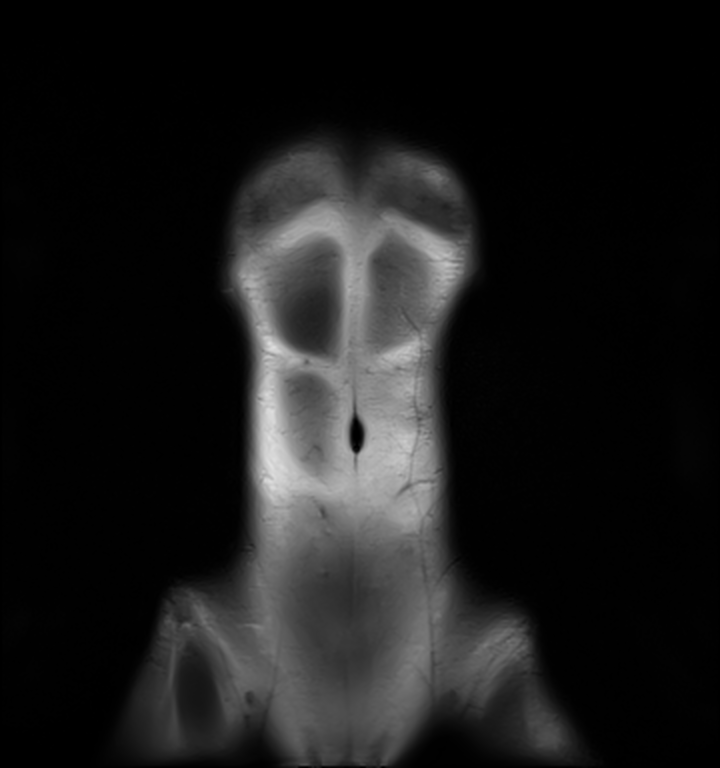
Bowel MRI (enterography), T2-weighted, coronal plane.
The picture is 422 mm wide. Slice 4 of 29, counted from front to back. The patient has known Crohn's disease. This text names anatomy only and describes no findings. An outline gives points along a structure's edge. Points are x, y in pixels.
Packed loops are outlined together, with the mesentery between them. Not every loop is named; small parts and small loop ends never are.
None of the segments from stomach to rectum is seen here.